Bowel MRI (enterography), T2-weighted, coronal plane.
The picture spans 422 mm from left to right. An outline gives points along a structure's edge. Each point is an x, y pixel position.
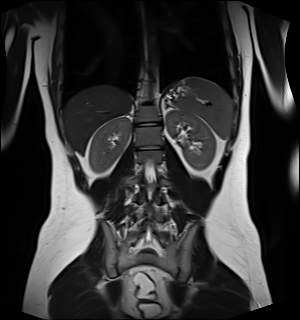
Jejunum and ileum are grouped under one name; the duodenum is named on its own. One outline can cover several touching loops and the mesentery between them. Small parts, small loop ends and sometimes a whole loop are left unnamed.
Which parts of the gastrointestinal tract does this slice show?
This slice shows the stomach on the left side, the sigmoid colon and the rectum.
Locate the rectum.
Outline 149,278 151,278 155,283 155,290 157,294 156,301 162,306 162,311 153,319 145,319 142,316 136,307 138,300 134,296 136,287 134,283 143,282.
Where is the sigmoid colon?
Outline 139,271 145,272 150,277 143,281 134,282 132,279 133,275.
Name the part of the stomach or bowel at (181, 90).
Stomach.